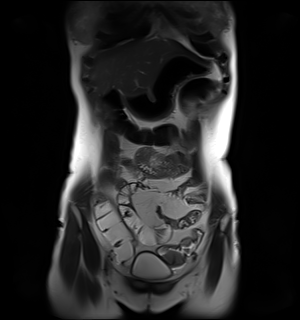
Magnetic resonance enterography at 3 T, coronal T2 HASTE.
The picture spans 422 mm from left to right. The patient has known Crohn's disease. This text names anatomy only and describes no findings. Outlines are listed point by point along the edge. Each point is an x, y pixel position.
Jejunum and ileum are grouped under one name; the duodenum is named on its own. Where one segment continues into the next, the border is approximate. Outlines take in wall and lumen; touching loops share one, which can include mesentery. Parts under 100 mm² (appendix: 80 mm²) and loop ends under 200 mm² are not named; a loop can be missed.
The slice passes through the stomach, the small intestine on both sides, the cecum on the right side, the ascending colon on the right side, the transverse colon on both sides, the descending colon on the left side and the sigmoid colon.
Bowel segments:
- Stomach: outline (178, 55) (186, 56) (198, 62) (208, 61) (211, 64) (211, 71) (205, 75) (190, 77) (176, 88) (174, 106) (167, 116) (153, 121) (135, 117) (126, 105) (126, 98) (143, 93) (151, 97) (152, 87) (163, 65) (172, 57)
- Small intestine: outline (141, 147) (151, 147) (157, 152) (166, 156) (180, 152) (191, 163) (191, 166) (187, 172) (174, 178) (165, 177) (149, 179) (148, 184) (154, 188) (138, 188) (130, 196) (134, 209) (146, 226) (153, 228) (164, 222) (156, 213) (156, 207) (158, 205) (161, 207) (161, 211) (164, 215) (175, 220) (181, 218) (195, 208) (193, 204) (186, 204) (180, 198) (169, 197) (165, 193) (167, 191) (174, 190) (179, 185) (186, 181) (192, 175) (193, 170) (196, 170) (199, 173) (201, 181) (198, 185) (190, 187) (189, 190) (197, 194) (203, 193) (205, 195) (205, 208) (199, 219) (193, 224) (181, 229) (173, 229) (171, 237) (167, 242) (161, 245) (157, 244) (147, 246) (138, 241) (134, 249) (134, 254) (131, 258) (122, 263) (114, 264) (110, 257) (112, 247) (102, 235) (102, 233) (105, 236) (108, 234) (121, 219) (116, 206) (116, 196) (118, 191) (113, 181) (119, 177) (127, 182) (135, 182) (137, 179) (131, 171) (122, 165) (120, 173) (115, 172) (111, 167) (111, 164) (117, 162) (122, 158) (133, 159) (136, 151)
- Cecum: outline (111, 203) (115, 205) (120, 216) (120, 219) (117, 224) (105, 235) (103, 232) (98, 229) (95, 223) (93, 208) (106, 207)
- Ascending colon: outline (98, 193) (103, 194) (109, 198) (112, 202) (106, 206) (94, 206) (94, 197)
- Transverse colon: outline (112, 89) (119, 93) (122, 109) (127, 115) (127, 117) (140, 129) (152, 129) (161, 124) (171, 123) (176, 126) (178, 136) (167, 145) (157, 146) (134, 143) (122, 134) (112, 130) (105, 120) (106, 115) (110, 110) (102, 101) (102, 97); outline (195, 78) (208, 78) (212, 80) (214, 82) (214, 88) (209, 92) (206, 98) (197, 98) (189, 101) (185, 111) (183, 111) (179, 106) (179, 91) (186, 82)
- Descending colon: outline (193, 228) (200, 228) (204, 233) (200, 243) (192, 254) (184, 248) (182, 239) (189, 236)
- Sigmoid colon: outline (181, 240) (183, 248) (191, 255) (180, 266) (172, 267) (156, 252) (156, 249) (162, 245) (177, 245)